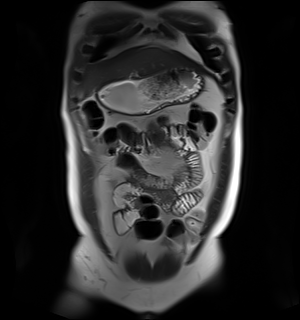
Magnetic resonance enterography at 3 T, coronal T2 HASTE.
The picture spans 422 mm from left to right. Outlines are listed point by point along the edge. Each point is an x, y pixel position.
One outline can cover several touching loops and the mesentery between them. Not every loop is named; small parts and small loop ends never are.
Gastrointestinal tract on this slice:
- Stomach: outline 172,67 184,67 196,71 204,78 205,83 203,90 196,97 186,103 169,105 150,114 144,115 127,115 111,111 102,106 95,97 96,90 108,82 127,78 142,78
- Small intestine (jejunum and ileum): outline 206,135 210,135 207,144 203,149 198,151 201,157 203,170 203,178 196,187 203,193 200,201 182,216 177,216 170,212 165,212 159,205 154,202 150,195 144,193 137,199 140,218 134,222 133,226 127,232 122,235 117,234 112,219 113,212 118,209 112,199 113,190 115,186 124,182 130,176 132,169 119,166 117,164 118,155 109,155 108,149 119,141 128,144 135,144 144,137 159,137 174,140 181,137 196,139, minus the area inside outline 163,145 171,147 174,153 178,157 182,158 184,162 185,168 181,172 174,175 171,181 159,175 148,172 139,163 135,156 135,155 148,156 153,154 156,152 156,148 159,148
- Transverse colon: outline 89,99 94,100 97,103 104,116 103,125 98,130 98,134 95,136 93,136 86,129 82,118 81,106; outline 192,103 199,104 204,110 210,111 216,116 217,123 210,134 196,138 181,136 174,139 159,136 144,136 135,143 128,143 119,140 112,145 108,145 100,139 100,136 105,129 115,127 122,122 129,124 139,132 145,132 148,124 161,115 166,116 170,124 185,124 188,120 188,112
- Descending colon: outline 186,216 190,216 195,220 200,221 202,223 203,228 198,232 193,232 194,231 188,227 185,223
- Sigmoid colon: outline 144,194 150,196 154,204 158,208 159,213 156,219 160,220 163,225 161,233 154,239 140,239 136,236 134,230 135,222 141,218 138,199; outline 173,219 179,219 183,222 185,228 197,238 197,242 195,244 192,244 187,238 184,243 181,243 166,235 167,227